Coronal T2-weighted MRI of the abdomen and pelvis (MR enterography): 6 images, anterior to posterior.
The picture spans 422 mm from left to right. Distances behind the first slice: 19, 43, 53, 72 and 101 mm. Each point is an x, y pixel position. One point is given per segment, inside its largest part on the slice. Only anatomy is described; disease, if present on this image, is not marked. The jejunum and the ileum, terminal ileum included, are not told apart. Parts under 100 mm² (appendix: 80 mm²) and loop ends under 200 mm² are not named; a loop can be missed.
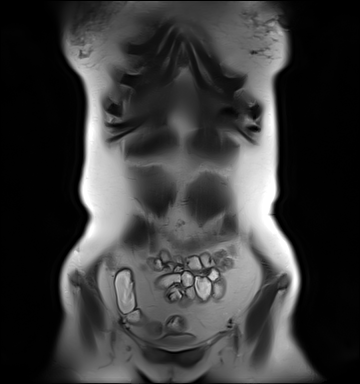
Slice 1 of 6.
Jejunum/ileum (214, 274), transverse colon (192, 245).
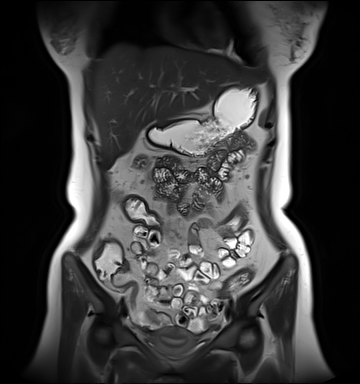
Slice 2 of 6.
Stomach (235, 108), jejunum/ileum (186, 277), appendix (133, 283), cecum (105, 273), ascending colon (111, 252), transverse colon (134, 207), sigmoid colon (243, 277).
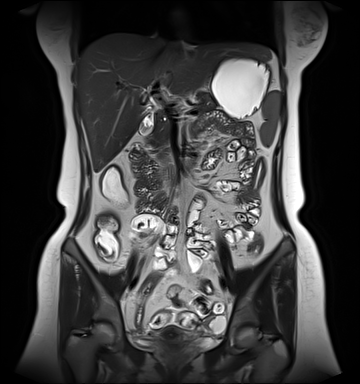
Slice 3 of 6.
Stomach (239, 85), duodenum (203, 125), jejunum/ileum (152, 225), ascending colon (106, 243), transverse colon (111, 186), sigmoid colon (146, 289).
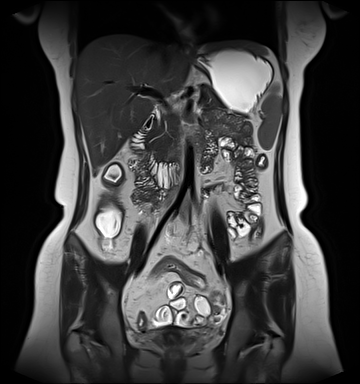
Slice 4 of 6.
Stomach (240, 78), duodenum (166, 175), jejunum/ileum (257, 209), ascending colon (108, 219), transverse colon (113, 176), descending colon (261, 161), sigmoid colon (169, 263), rectum (173, 354).
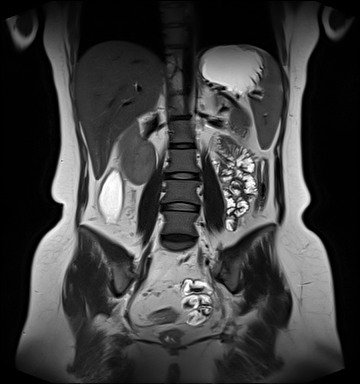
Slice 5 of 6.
Stomach (239, 69), jejunum/ileum (250, 183), ascending colon (111, 195), transverse colon (114, 173), descending colon (263, 167), sigmoid colon (165, 316), rectum (172, 337).
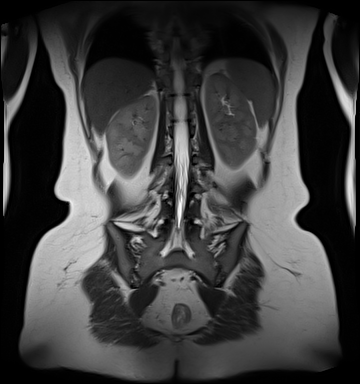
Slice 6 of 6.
Rectum (181, 315).
Course from stomach to rectum: stomach (slices 2, 3, 4 and 5); duodenum (slices 3 and 4); jejunum/ileum (slices 1, 2, 3, 4 and 5); appendix (slice 2); cecum (slice 2); ascending colon (slices 2, 3, 4 and 5); transverse colon (slices 1, 2, 3, 4 and 5); descending colon (slices 4 and 5); sigmoid colon (slices 2, 3, 4 and 5); rectum (slices 4, 5 and 6).